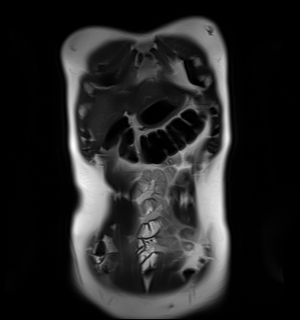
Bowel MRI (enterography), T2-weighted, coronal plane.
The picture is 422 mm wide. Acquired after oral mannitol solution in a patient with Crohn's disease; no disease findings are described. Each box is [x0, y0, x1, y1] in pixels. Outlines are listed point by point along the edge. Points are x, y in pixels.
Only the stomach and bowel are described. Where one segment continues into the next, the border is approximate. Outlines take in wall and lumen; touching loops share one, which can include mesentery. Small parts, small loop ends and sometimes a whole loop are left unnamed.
The slice passes through the stomach, the small intestine on both sides of the midline, the transverse colon on both sides of the midline and the sigmoid colon to the left of the midline.
The stomach is seen at outline 180,94 185,95 186,99 184,105 177,113 170,117 161,125 156,127 146,127 138,121 137,114 147,106 159,99 173,97.
The small intestine appears in 2 parts: outline 124,198 133,202 134,212 138,221 137,226 128,239 133,244 137,238 137,233 141,224 146,223 157,217 162,217 164,220 164,223 157,234 162,237 177,239 180,243 174,248 166,247 163,244 153,243 154,250 159,252 160,254 155,266 150,267 145,271 141,270 135,254 121,256 118,253 117,258 112,263 110,269 106,272 101,271 97,268 91,258 91,250 93,244 98,240 97,239 100,234 99,231 102,229 103,225 107,221 115,200 118,199 121,201, minus the area inside outline 116,223 117,223 117,224 115,227 115,230 114,230 113,229 111,229 113,227 114,224 115,224 and outline 107,235 112,241 116,241 116,244 119,249 117,253 106,253 106,244 102,240; outline 169,168 176,169 176,174 166,186 163,194 160,196 155,196 158,199 158,205 150,213 143,213 141,203 145,199 154,195 155,180 153,178 149,181 147,189 138,198 133,197 130,194 131,190 134,187 133,184 141,177 142,173 146,170 159,170 164,174 166,170.
The transverse colon is seen at outline 188,108 203,111 206,115 206,119 202,131 184,148 177,151 174,154 168,155 162,162 156,164 145,163 140,160 132,163 120,157 118,153 119,143 112,127 112,123 117,118 122,116 127,117 128,123 134,132 133,143 137,150 139,137 141,135 146,135 158,129 164,130 165,127 173,119 179,117 180,114.
The sigmoid colon occupies box [183, 268, 194, 279].